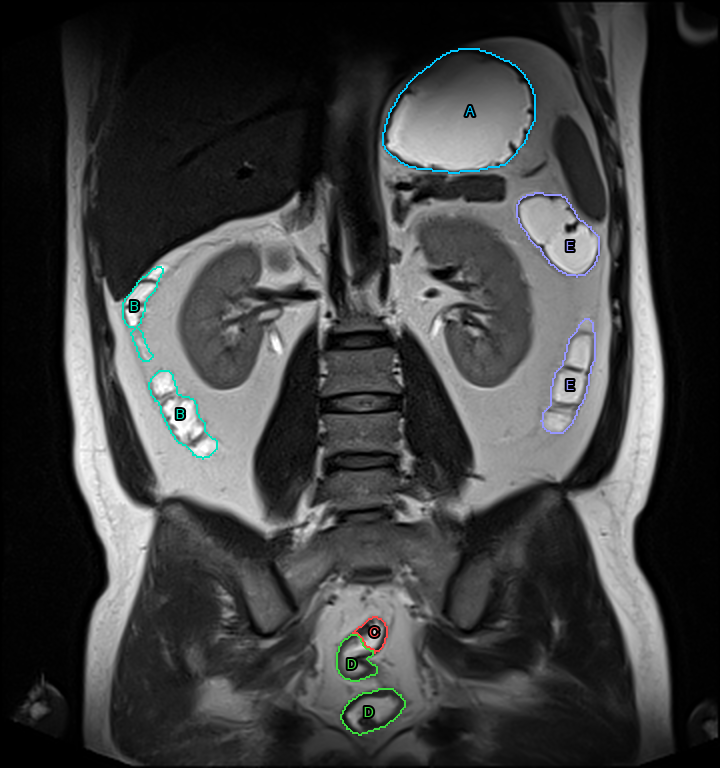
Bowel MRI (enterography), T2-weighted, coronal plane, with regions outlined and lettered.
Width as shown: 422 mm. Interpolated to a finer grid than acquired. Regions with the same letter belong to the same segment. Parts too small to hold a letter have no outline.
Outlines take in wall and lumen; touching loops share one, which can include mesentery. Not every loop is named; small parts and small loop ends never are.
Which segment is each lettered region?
A: stomach
B: ascending colon
C: sigmoid colon
D: rectum
E: descending colon